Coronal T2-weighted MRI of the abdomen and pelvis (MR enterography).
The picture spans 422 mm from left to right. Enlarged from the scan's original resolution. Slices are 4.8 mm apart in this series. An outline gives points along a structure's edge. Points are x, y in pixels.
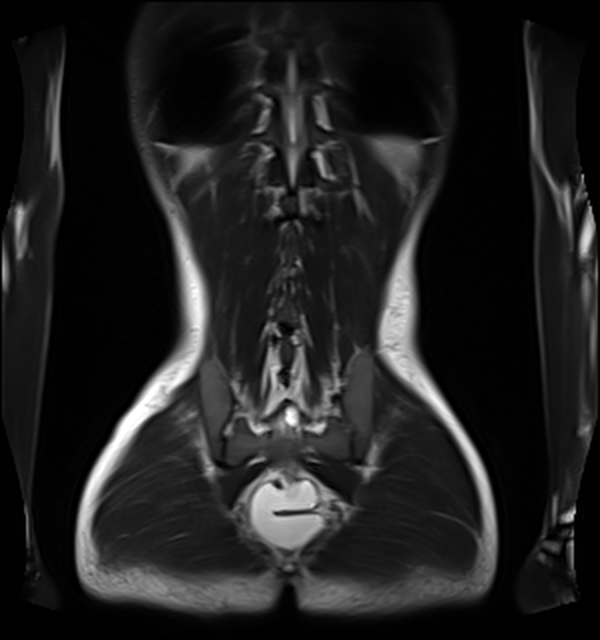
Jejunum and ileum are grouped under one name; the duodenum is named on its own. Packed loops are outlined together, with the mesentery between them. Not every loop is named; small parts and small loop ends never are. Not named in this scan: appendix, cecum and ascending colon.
The rectum occupies outline (282, 476) (313, 480) (321, 492) (317, 511) (325, 518) (325, 529) (309, 545) (293, 553) (284, 553) (262, 543) (248, 525) (248, 496) (252, 490) (266, 480).